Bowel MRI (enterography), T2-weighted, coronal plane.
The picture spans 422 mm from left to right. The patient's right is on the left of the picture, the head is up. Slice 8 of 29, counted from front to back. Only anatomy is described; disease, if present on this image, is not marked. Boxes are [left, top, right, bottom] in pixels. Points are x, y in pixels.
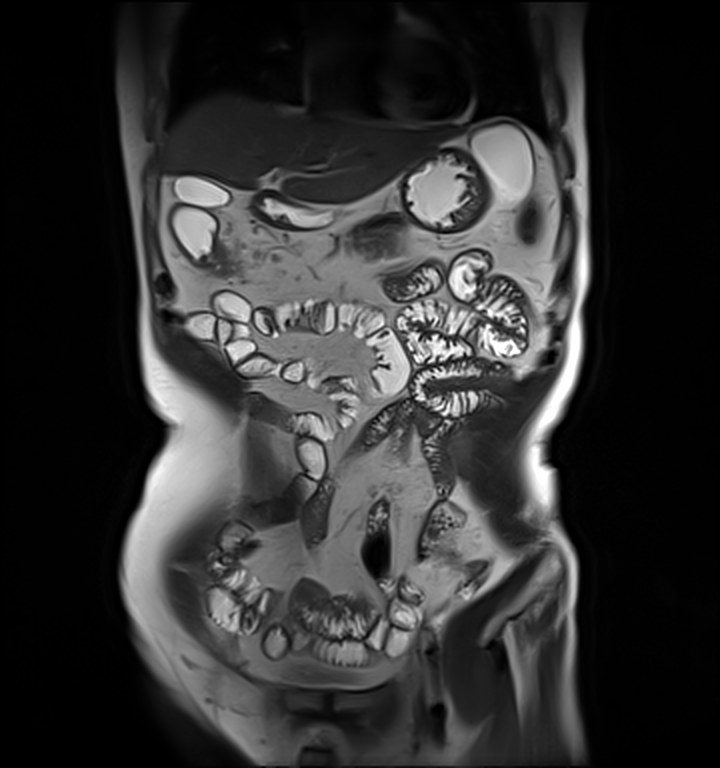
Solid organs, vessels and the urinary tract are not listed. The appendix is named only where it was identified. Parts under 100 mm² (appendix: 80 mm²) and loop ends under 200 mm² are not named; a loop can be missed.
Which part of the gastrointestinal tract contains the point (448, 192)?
Stomach.
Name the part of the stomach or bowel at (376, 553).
Sigmoid colon.
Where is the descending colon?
Box [516, 196, 541, 245].
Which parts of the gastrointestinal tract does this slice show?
This slice shows the stomach on both sides of the midline, the duodenum to the left of the midline, the small bowel on both sides of the midline, the transverse colon on both sides of the midline, the descending colon to the left of the midline and the sigmoid colon.